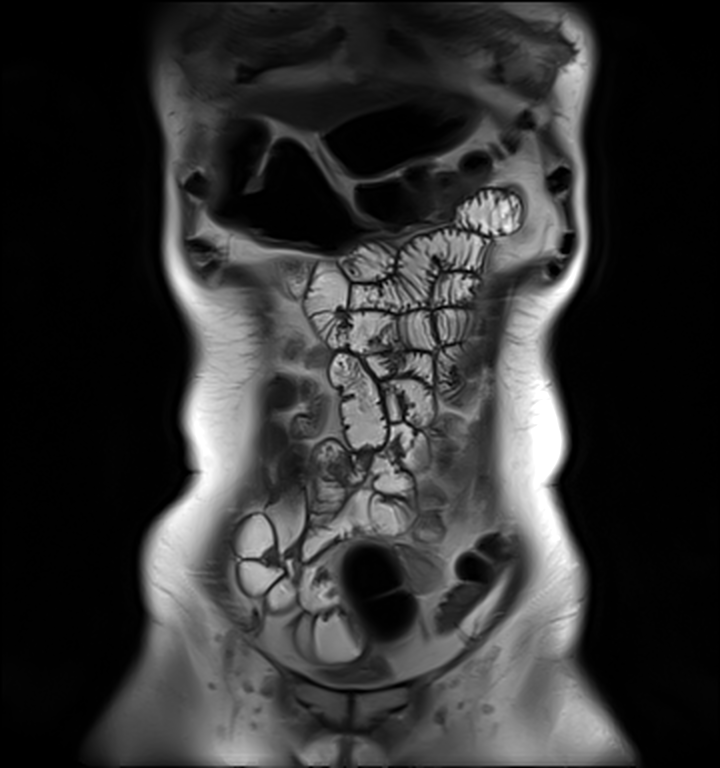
Coronal T2-weighted MRI of the abdomen and pelvis (MR enterography).
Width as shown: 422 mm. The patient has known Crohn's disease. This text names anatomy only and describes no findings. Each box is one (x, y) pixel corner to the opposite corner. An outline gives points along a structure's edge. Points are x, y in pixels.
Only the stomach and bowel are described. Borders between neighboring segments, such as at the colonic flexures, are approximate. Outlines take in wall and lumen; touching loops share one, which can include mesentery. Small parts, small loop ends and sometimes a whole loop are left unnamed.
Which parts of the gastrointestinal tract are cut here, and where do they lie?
The slice passes through the stomach, the jejunum/ileum on both sides, the transverse colon on both sides and the sigmoid colon.
The stomach is seen at box (322, 92) to (483, 177).
Jejunum/ileum, 2 separate parts: outline 498,186 521,188 525,217 515,233 493,240 481,276 483,287 477,309 485,320 481,341 489,352 491,367 481,378 471,407 452,409 439,404 440,412 457,414 465,425 453,438 455,451 449,467 432,467 417,476 419,487 429,486 439,498 437,515 443,524 443,537 431,545 420,545 409,533 393,539 354,535 328,549 321,556 321,563 337,582 345,609 361,624 365,645 361,655 349,663 324,665 306,659 294,649 288,629 298,610 272,615 264,609 261,599 244,595 236,581 232,547 238,520 248,512 261,510 274,497 262,471 264,424 273,422 285,430 306,407 298,401 289,409 266,411 260,392 268,380 278,374 311,380 323,396 325,419 321,431 315,437 295,440 307,444 310,460 312,448 320,440 330,436 342,439 338,394 328,383 326,368 310,367 303,359 286,359 282,355 284,342 294,336 303,340 306,350 323,348 324,342 314,333 302,304 276,287 274,264 282,258 339,262 370,238 403,244 418,232 453,224 462,204 478,192; box (402, 546) to (441, 589).
Transverse colon: outline 238,120 265,122 272,142 276,138 301,142 352,206 352,192 360,182 399,176 416,162 455,170 464,154 485,152 490,142 504,132 517,134 519,143 513,153 493,166 489,181 469,184 449,221 407,235 372,235 341,255 318,255 264,247 212,221 206,198 214,142 226,126.
Sigmoid colon, 2 separate parts: box (340, 542) to (417, 643); outline 486,534 499,534 505,542 505,561 499,575 483,599 453,629 440,631 440,604 452,588 462,583 456,577 454,564 460,554 471,550.